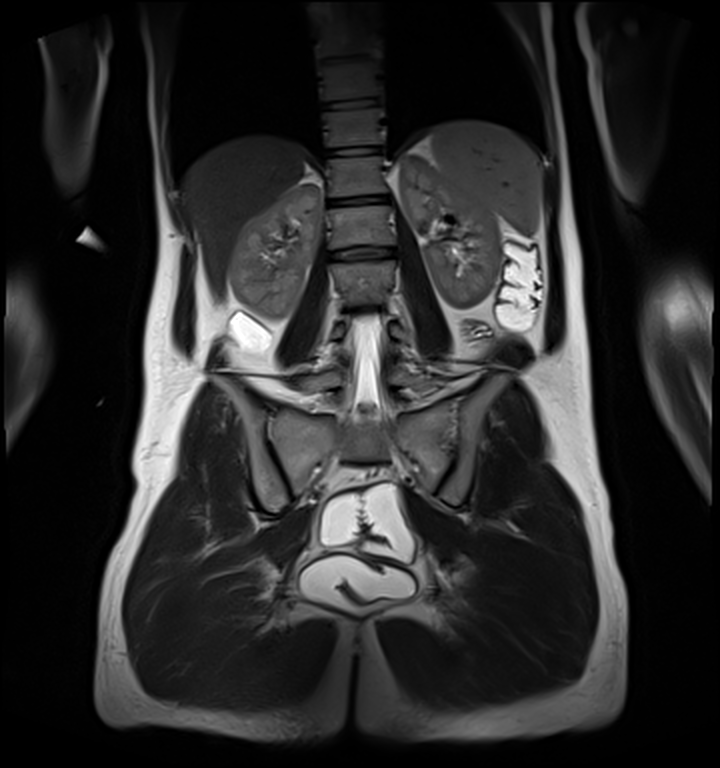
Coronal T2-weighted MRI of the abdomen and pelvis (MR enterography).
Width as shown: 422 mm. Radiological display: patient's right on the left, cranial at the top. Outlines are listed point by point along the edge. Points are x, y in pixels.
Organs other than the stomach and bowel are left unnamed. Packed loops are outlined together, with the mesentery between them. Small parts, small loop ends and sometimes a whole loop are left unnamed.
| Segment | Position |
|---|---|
| small intestine (jejunum and ileum) | outline (468, 320) (487, 322) (493, 328) (493, 337) (477, 343) (466, 341) (462, 324) |
| ascending colon | outline (234, 308) (245, 308) (271, 328) (273, 341) (267, 351) (240, 349) (226, 337) (226, 320) |
| descending colon | outline (504, 230) (533, 238) (541, 254) (543, 297) (537, 319) (527, 331) (502, 329) (492, 315) (494, 294) (500, 285) (504, 263) |
| sigmoid colon | outline (370, 482) (393, 482) (403, 490) (403, 519) (417, 536) (415, 555) (400, 557) (369, 529) (345, 547) (324, 547) (318, 543) (318, 516) (324, 502) (346, 488) (365, 486) (365, 492) |
| rectum | outline (366, 534) (377, 534) (400, 558) (417, 554) (409, 566) (419, 584) (415, 597) (403, 601) (376, 599) (359, 613) (340, 613) (314, 605) (298, 593) (296, 578) (304, 564) (324, 552) (355, 554) (356, 542) |